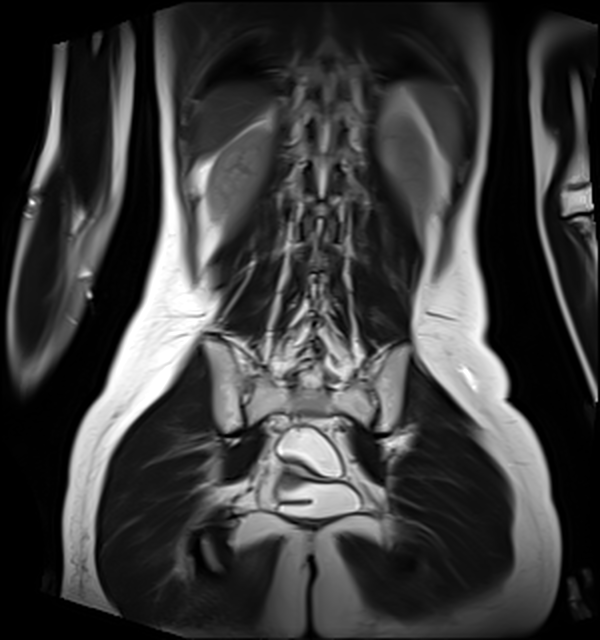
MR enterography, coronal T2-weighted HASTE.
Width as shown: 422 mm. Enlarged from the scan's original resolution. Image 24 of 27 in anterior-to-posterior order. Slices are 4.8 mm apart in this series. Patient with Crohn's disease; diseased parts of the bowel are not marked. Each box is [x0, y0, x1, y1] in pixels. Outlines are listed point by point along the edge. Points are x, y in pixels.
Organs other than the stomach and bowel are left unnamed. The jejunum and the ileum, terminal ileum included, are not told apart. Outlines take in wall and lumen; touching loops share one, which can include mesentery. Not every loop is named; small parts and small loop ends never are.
This slice shows the sigmoid colon and the rectum.
{"sigmoid colon": "box [274, 424, 335, 471]", "rectum": "outline 332,448 339,450 345,462 343,479 359,490 363,507 357,513 331,521 306,521 280,515 272,493 278,478 282,474 295,474 319,480 310,472 328,469"}